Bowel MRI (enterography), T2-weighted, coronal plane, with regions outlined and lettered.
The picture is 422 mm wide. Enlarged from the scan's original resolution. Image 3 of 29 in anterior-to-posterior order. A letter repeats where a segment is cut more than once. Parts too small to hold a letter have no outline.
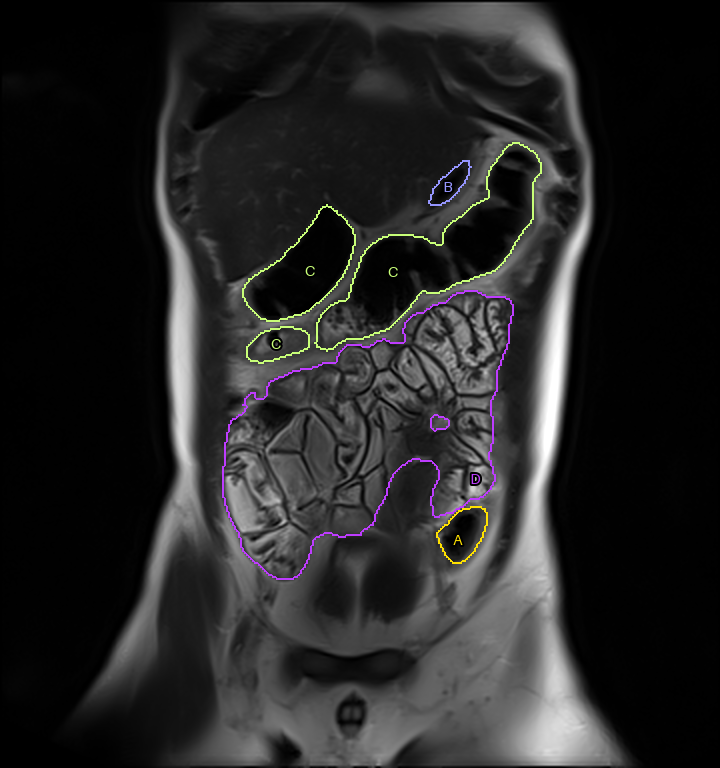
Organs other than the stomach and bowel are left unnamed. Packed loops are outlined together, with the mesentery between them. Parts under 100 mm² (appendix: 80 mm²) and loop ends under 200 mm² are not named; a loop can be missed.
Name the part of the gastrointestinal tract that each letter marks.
A: descending colon
B: stomach
C: transverse colon
D: small bowel